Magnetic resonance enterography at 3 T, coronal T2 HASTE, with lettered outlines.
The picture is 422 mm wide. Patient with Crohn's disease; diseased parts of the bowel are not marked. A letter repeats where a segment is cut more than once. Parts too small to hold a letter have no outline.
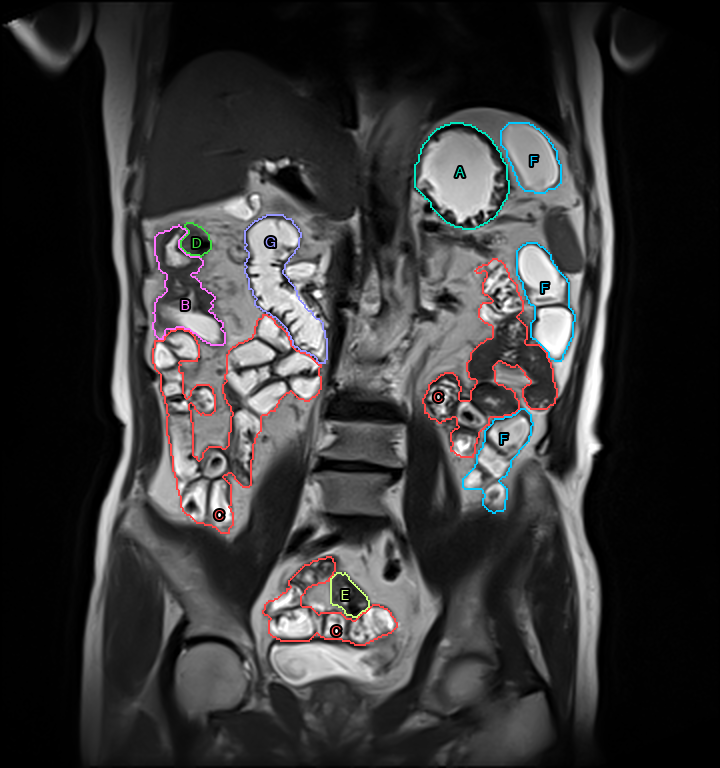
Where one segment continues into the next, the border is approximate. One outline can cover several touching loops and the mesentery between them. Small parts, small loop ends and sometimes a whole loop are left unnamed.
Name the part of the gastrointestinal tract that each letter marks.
A: stomach
B: ascending colon
C: small intestine (jejunum and ileum)
D: transverse colon
E: sigmoid colon
F: descending colon
G: duodenum